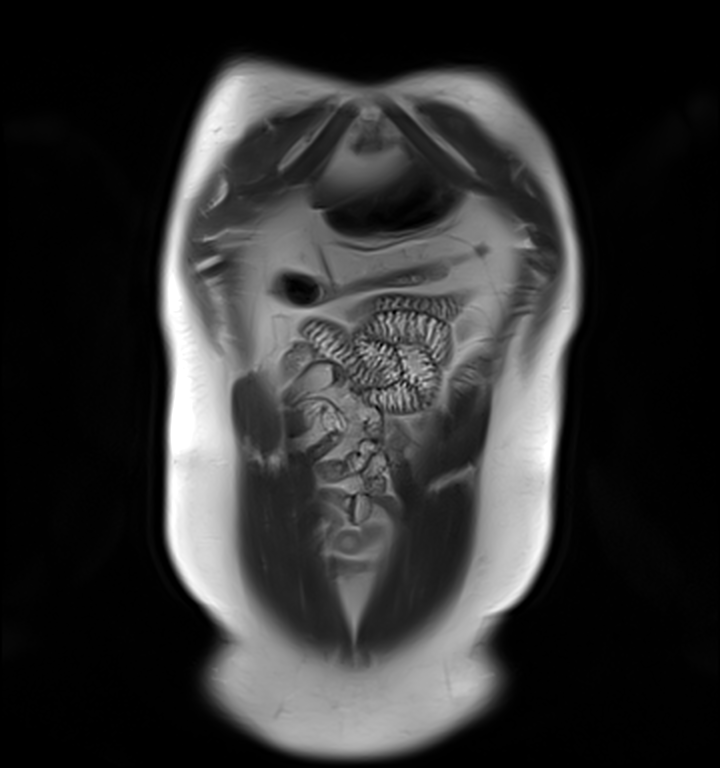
Magnetic resonance enterography at 3 T, coronal T2 HASTE.
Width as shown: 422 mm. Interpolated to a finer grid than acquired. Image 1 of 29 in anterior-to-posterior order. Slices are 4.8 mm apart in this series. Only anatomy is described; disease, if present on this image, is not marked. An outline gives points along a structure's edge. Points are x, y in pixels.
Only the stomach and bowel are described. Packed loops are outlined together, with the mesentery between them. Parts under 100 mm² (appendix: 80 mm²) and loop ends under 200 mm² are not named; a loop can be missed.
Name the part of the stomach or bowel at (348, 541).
Small intestine.
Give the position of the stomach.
Outline 414,170 433,174 448,188 457,190 461,196 459,207 421,231 389,239 356,237 328,225 326,216 330,210 383,194 388,184.
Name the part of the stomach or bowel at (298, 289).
Transverse colon.
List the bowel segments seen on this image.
The slice passes through the stomach, the small intestine on both sides and the transverse colon on both sides.